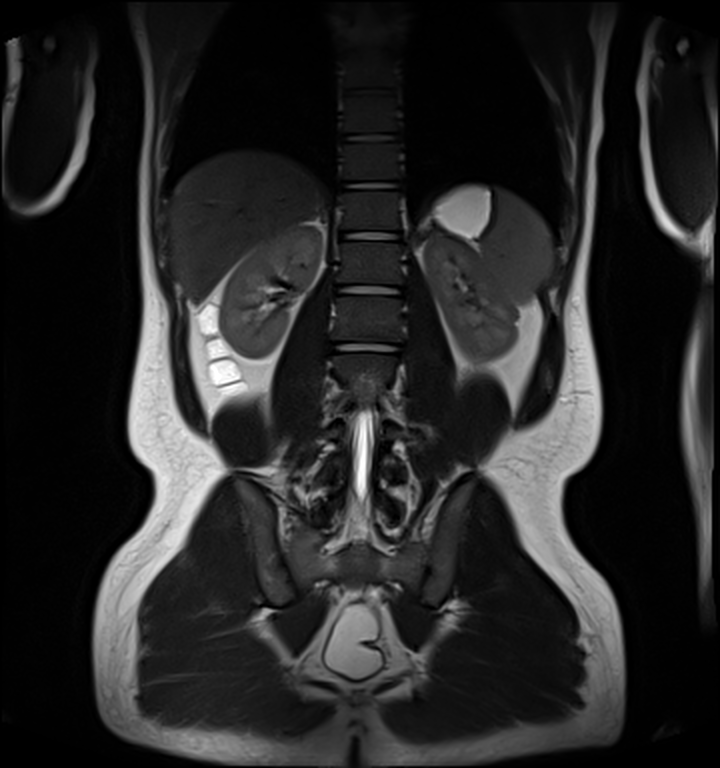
MR enterography, coronal T2-weighted HASTE.
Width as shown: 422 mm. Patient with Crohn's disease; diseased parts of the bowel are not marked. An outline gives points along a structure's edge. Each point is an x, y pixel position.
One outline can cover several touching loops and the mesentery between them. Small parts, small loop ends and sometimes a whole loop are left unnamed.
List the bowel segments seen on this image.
Seen on this image: the stomach on the left side, the ascending colon on the right side and the rectum.
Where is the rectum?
Outline (356, 598) (369, 600) (381, 612) (383, 633) (379, 645) (385, 654) (385, 669) (367, 681) (350, 683) (324, 667) (322, 646) (340, 608).
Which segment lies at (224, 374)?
Ascending colon.
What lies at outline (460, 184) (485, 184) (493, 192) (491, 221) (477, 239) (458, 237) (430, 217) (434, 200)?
Stomach.